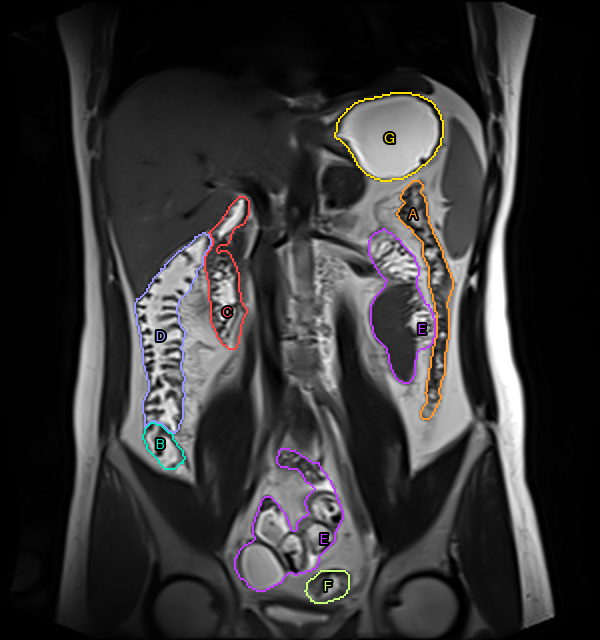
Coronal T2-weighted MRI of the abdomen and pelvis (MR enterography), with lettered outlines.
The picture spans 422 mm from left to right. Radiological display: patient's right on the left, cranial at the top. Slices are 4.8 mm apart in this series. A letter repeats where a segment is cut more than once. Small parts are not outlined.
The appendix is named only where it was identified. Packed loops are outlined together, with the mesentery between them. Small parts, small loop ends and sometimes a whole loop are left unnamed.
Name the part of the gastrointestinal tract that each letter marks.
A: descending colon
B: cecum
C: duodenum
D: ascending colon
E: jejunum/ileum
F: sigmoid colon
G: stomach